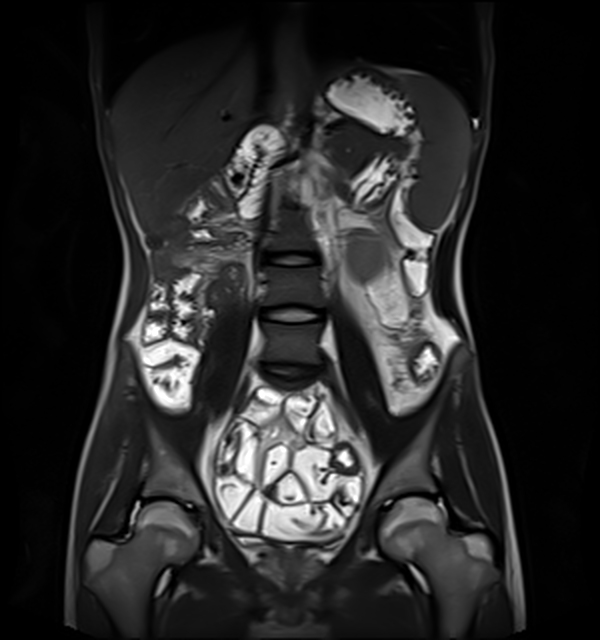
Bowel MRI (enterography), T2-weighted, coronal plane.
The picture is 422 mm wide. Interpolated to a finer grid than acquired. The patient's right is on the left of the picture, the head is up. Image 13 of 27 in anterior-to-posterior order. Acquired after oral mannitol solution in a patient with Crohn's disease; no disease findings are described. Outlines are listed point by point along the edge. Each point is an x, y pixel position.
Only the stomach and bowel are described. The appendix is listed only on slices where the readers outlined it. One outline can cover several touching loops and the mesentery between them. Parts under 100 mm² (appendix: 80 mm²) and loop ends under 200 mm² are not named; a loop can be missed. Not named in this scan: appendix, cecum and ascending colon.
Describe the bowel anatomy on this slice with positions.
Seen on this image: the stomach on the left side, the duodenum, the small intestine on both sides, the transverse colon on the left side, the descending colon on the left side and the sigmoid colon on the left side.
The stomach appears in 2 parts: outline 358,68 379,72 405,92 417,112 417,125 409,135 403,139 380,137 357,121 340,115 324,101 322,90 330,80; outline 378,154 391,154 397,158 399,181 381,205 373,209 356,209 352,205 350,180.
The duodenum lies at outline 254,122 271,122 281,128 287,136 287,149 277,162 271,183 265,190 261,217 246,221 238,215 238,196 228,187 224,166 236,140.
Small intestine, 2 separate parts: outline 222,170 229,191 237,196 237,215 251,232 251,245 237,253 218,253 207,247 194,247 191,251 222,262 241,262 245,268 245,283 243,289 217,312 209,328 193,378 191,407 184,405 183,411 170,411 156,403 140,359 142,346 138,338 146,315 144,298 148,286 154,281 152,250 146,240 162,224 181,216 186,204 206,180; outline 258,386 269,386 284,394 317,388 323,394 337,424 329,465 340,474 359,474 363,478 359,505 345,525 331,531 306,533 295,539 276,539 257,531 242,531 222,513 212,489 216,444, excluding the area inside outline 278,418 283,418 292,432 303,436 303,445 292,451 285,443 274,443 258,457 260,430.
The transverse colon occupies outline 384,266 395,270 409,310 409,329 401,337 392,335 380,325 374,302 366,291 368,282.
The descending colon lies at outline 396,188 403,188 401,197 407,217 422,230 435,234 429,266 425,323 433,332 433,341 441,350 441,363 433,377 419,385 412,379 406,361 406,346 412,342 396,341 396,338 408,333 412,309 408,288 396,269 402,250 388,225 388,206.
The sigmoid colon occupies outline 340,442 347,442 357,450 361,462 359,471 344,473 330,465 332,448.